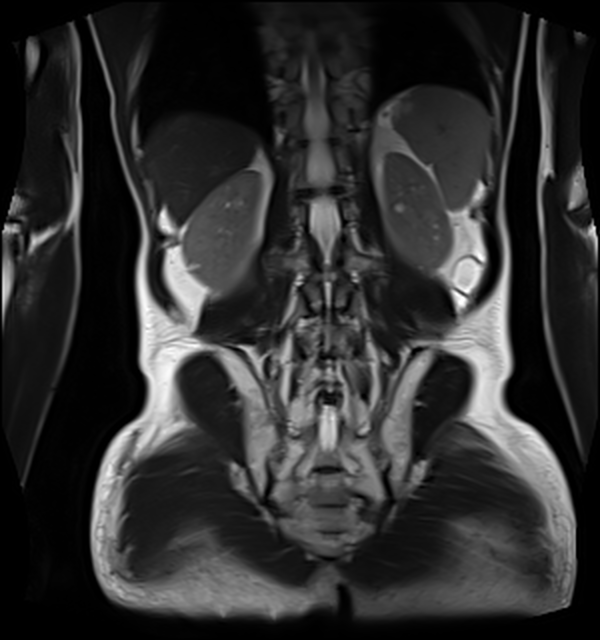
Coronal T2-weighted MRI of the abdomen and pelvis (MR enterography).
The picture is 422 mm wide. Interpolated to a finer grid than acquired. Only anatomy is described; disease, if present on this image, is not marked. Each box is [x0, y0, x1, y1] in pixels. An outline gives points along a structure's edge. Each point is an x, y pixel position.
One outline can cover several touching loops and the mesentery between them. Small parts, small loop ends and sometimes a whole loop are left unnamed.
Seen on this image: the stomach on the left side and the descending colon on the left side.
{"stomach": "box [376, 106, 391, 125]", "descending colon": "box [450, 250, 485, 309]"}